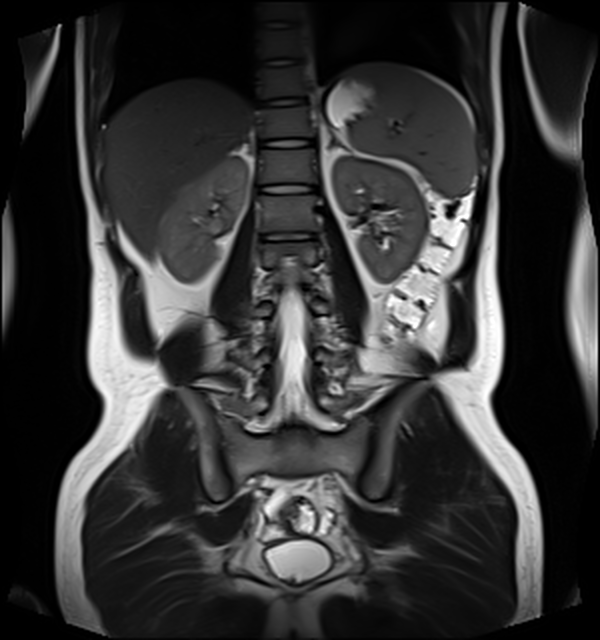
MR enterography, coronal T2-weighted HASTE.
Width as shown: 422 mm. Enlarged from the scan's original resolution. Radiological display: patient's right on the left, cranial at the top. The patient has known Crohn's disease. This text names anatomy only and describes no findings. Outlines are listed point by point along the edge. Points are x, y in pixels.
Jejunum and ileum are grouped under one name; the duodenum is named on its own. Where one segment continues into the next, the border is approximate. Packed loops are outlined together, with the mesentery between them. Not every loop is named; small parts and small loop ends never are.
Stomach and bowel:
- Stomach: outline 344,76 367,78 377,88 377,97 369,115 358,119 345,131 338,131 324,119 322,100 326,90
- Small bowel: outline 328,508 335,510 337,517 329,535 322,537 316,531 316,524 322,512
- Descending colon: outline 428,188 452,200 457,200 468,190 473,190 477,197 471,204 471,217 461,241 441,274 437,299 425,323 409,343 399,349 386,349 380,341 380,328 386,319 384,298 396,278 416,259 426,237 428,204 424,192
- Sigmoid colon: outline 276,490 283,492 286,498 305,496 311,500 321,514 313,535 294,533 281,523 264,519 262,504
- Rectum: outline 266,522 281,524 294,534 323,540 335,554 333,569 299,587 286,585 272,577 260,555 264,547 260,536